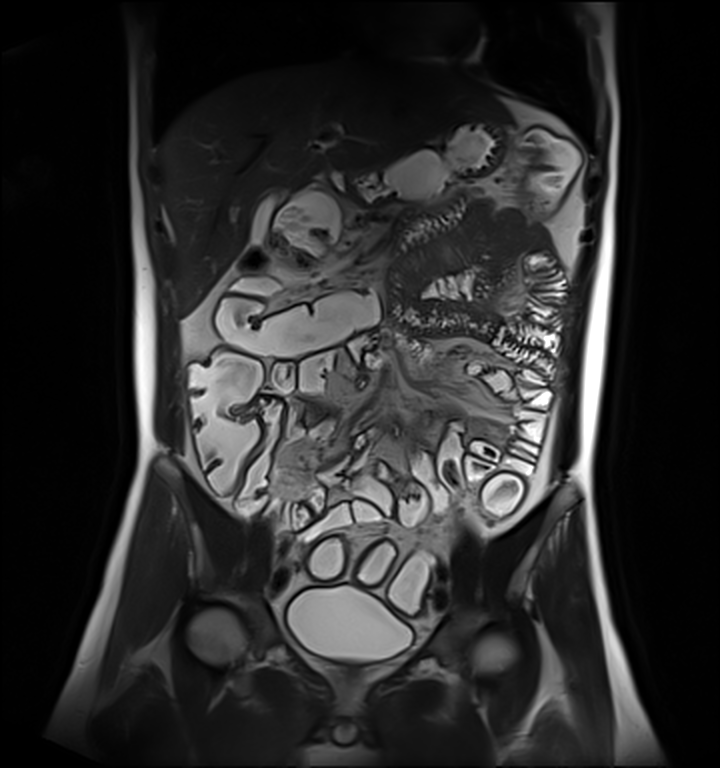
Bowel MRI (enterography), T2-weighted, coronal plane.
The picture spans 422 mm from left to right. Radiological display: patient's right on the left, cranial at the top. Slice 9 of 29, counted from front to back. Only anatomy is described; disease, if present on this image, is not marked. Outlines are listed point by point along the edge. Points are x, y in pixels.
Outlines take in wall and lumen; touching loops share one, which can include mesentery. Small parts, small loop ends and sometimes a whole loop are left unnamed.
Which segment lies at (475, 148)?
Stomach.
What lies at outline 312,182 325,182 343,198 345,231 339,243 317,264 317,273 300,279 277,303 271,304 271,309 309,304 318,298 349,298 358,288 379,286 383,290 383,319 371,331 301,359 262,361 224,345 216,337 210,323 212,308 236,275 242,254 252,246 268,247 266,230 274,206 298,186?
Transverse colon.
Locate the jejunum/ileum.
Outline 460,190 491,198 498,212 511,208 530,222 541,222 549,230 567,272 569,297 563,310 559,371 553,384 555,399 537,469 529,477 511,469 498,469 479,485 464,489 443,517 428,519 413,529 386,521 330,531 314,539 296,561 290,557 290,538 280,535 269,519 240,519 230,507 230,496 238,491 244,468 264,445 264,428 258,416 253,409 246,413 244,408 262,391 268,362 301,360 341,346 382,323 384,274 390,258 380,249 380,242 386,237 392,218 402,208 433,208, not counting the area inside outline 516,286 523,288 525,296 521,307 502,311 502,298, outline 444,338 473,338 511,366 490,365 477,359 465,364 465,373 505,406 507,421 468,417 452,409 441,422 435,443 417,433 411,436 405,452 407,475 402,475 385,459 370,457 372,446 384,434 399,440 406,433 400,418 390,415 352,433 347,451 324,461 313,472 307,491 299,499 284,499 272,493 272,470 282,444 309,440 323,448 334,441 340,416 322,401 332,374 339,374 363,392 374,376 383,374 402,356 423,358 430,351 430,340 and outline 334,494 345,494 345,497 338,497 337,499 332,499 332,496.
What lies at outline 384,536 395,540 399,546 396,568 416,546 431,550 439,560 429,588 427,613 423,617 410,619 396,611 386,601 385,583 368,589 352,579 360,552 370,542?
Sigmoid colon.
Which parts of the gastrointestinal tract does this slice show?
This slice shows the stomach, the jejunum/ileum on both sides of the midline, the cecum to the right of the midline, the ascending colon to the right of the midline, the transverse colon on both sides of the midline, the descending colon to the left of the midline and the sigmoid colon on both sides of the midline.